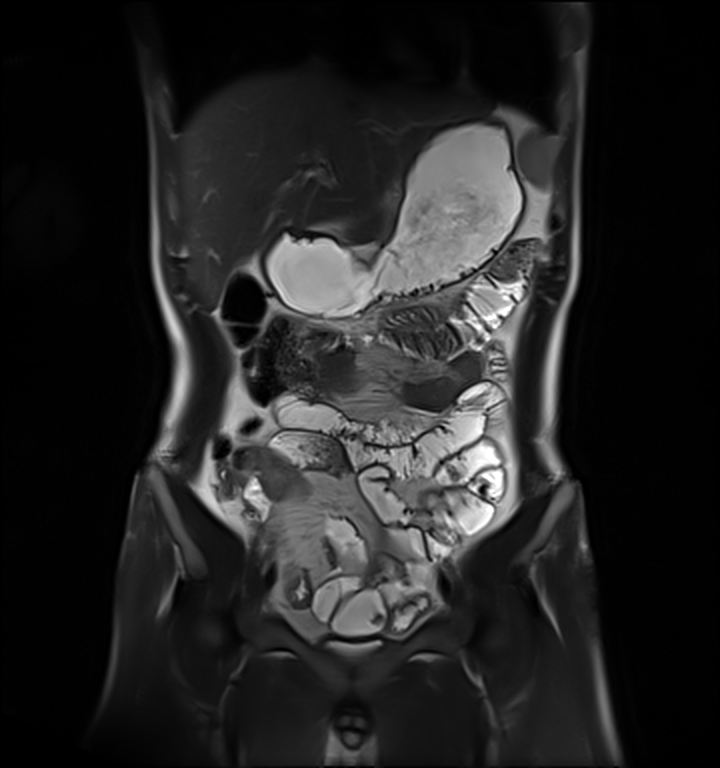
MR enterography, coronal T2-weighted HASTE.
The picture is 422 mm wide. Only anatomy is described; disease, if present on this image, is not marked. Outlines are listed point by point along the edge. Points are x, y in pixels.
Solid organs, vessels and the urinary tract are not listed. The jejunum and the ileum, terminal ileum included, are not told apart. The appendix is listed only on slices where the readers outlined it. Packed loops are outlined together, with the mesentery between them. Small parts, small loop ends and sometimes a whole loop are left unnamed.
The slice passes through the stomach on both sides of the midline, the jejunum/ileum on both sides of the midline, the cecum to the right of the midline, the ascending colon to the right of the midline, the transverse colon on both sides of the midline and the sigmoid colon to the left of the midline.
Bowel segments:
- Stomach: outline 464,120 499,120 509,128 515,169 527,194 519,227 485,267 445,289 396,299 387,305 372,305 361,315 347,319 302,315 274,297 262,275 260,256 280,230 295,226 327,232 369,260 392,233 402,178 416,152 438,128
- Jejunum/ileum: outline 490,340 503,344 509,364 509,375 503,384 505,407 487,426 487,435 501,448 507,474 501,501 496,503 493,497 459,481 448,481 439,487 433,479 392,481 393,491 414,510 437,512 445,504 443,513 457,533 471,537 462,537 451,555 433,568 427,586 431,607 405,633 386,633 371,641 334,637 307,609 288,605 284,595 286,578 294,568 305,568 315,586 328,575 324,549 324,520 328,516 347,516 367,542 372,558 384,551 384,528 362,499 353,473 346,471 336,477 317,469 295,470 303,476 309,490 307,499 274,501 271,517 265,523 248,523 242,517 242,484 254,472 236,467 236,448 265,446 278,429 272,408 286,394 309,384 312,374 338,350 353,354 361,362 363,387 353,397 342,397 335,391 326,395 334,406 364,422 391,420 400,426 417,424 427,428 442,416 406,407 398,397 400,386 445,374 446,362 468,350 477,352
- Cecum: outline 220,434 231,438 235,448 235,473 241,482 235,495 227,499 216,499 210,485 210,446
- Ascending colon: outline 250,416 259,416 263,420 261,429 253,435 240,435 240,422
- Transverse colon: outline 522,238 541,240 543,257 535,266 525,297 481,349 462,351 449,361 432,359 419,365 379,345 360,347 357,357 338,349 311,374 309,383 286,393 273,407 258,407 248,397 242,381 240,352 220,317 224,290 236,272 249,272 263,286 268,316 276,312 289,314 310,328 361,336 375,332 380,318 390,310 412,304 449,306 476,274 481,274 502,250
- Sigmoid colon: outline 448,482 459,482 495,500 497,517 485,531 477,535 462,535 446,517 443,505 437,511 420,507 420,488 428,484 439,488